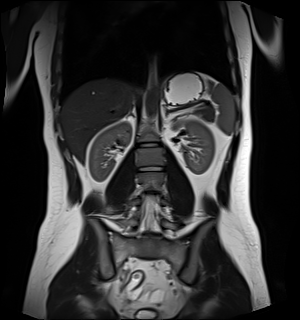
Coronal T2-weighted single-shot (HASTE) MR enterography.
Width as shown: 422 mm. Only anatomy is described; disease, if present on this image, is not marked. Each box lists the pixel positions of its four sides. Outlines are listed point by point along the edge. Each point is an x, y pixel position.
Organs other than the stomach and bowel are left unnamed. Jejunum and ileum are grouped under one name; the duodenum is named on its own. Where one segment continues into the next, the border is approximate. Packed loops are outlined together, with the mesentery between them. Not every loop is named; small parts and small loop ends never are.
This slice shows the stomach on the left side, the sigmoid colon and the rectum.
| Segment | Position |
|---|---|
| stomach | box left=163, top=72, right=204, bottom=106 |
| sigmoid colon | outline (135, 270) (141, 270) (144, 273) (145, 276) (140, 285) (140, 287) (144, 292) (152, 291) (155, 289) (163, 291) (163, 300) (159, 305) (142, 301) (139, 299) (131, 300) (128, 297) (125, 285) (128, 281) (131, 273) |
| rectum | box left=133, top=307, right=158, bottom=319 |